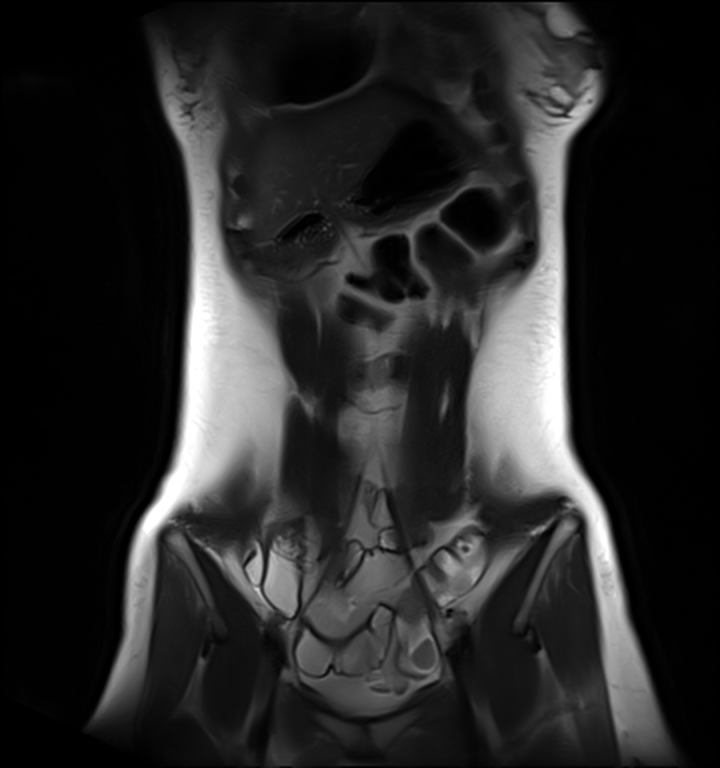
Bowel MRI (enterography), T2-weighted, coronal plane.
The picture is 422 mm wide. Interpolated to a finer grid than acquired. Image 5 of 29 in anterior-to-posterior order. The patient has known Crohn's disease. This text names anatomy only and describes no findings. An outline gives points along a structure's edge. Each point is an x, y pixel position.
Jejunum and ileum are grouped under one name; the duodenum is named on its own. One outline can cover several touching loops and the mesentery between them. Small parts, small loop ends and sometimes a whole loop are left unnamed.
Seen on this image: the stomach on both sides, the small bowel, the cecum on the right side, the transverse colon and the sigmoid colon.
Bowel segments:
- Stomach: outline 418,116 451,118 483,148 483,161 451,195 401,221 383,225 342,221 337,241 327,255 293,267 274,265 264,257 264,246 280,228 300,214 331,206 378,159 396,132
- Small bowel: outline 332,478 345,480 341,523 348,540 359,540 371,548 378,535 360,498 354,497 358,482 389,490 399,527 407,532 421,524 429,530 431,539 427,545 409,550 413,567 403,583 385,591 364,593 355,600 354,626 359,626 378,602 397,610 393,622 397,641 383,663 361,675 328,673 316,679 304,675 292,659 298,620 280,617 252,584 257,586 264,579 262,540 268,526 276,520 303,516 307,520 307,555 303,564 301,615 320,625 316,608 310,603 320,579 316,563 320,534 308,513 306,498 316,482
- Cecum: outline 254,528 259,532 263,546 263,579 257,585 248,581 236,555 238,544
- Transverse colon: outline 340,294 355,296 368,306 387,312 391,316 389,325 376,331 365,323 350,323 342,319 338,313; outline 390,234 403,234 407,238 411,265 429,288 423,299 388,303 346,283 346,274 350,272 372,273 372,246 376,240; outline 468,188 493,190 509,214 509,233 501,245 483,253 466,245 471,261 463,269 438,279 416,257 416,232 424,224 441,226 442,208
- Sigmoid colon: outline 472,524 485,526 493,538 491,563 469,593 431,620 439,644 433,671 421,679 408,677 394,665 398,641 394,622 400,602 412,587 414,572 428,556